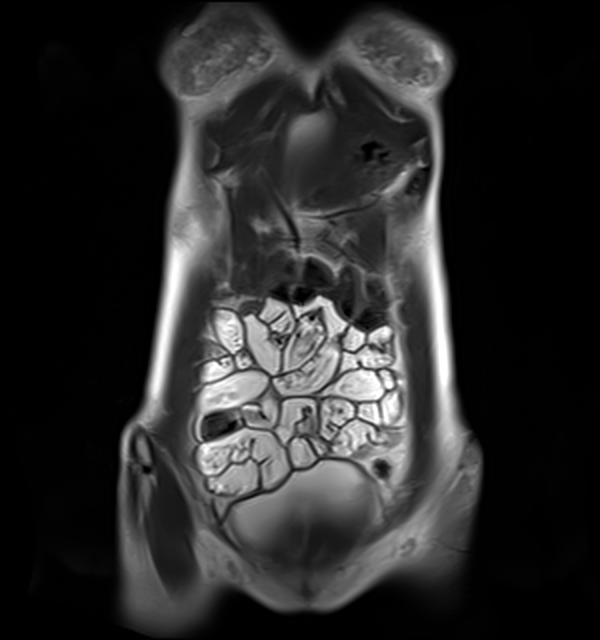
Bowel MRI (enterography), T2-weighted, coronal plane.
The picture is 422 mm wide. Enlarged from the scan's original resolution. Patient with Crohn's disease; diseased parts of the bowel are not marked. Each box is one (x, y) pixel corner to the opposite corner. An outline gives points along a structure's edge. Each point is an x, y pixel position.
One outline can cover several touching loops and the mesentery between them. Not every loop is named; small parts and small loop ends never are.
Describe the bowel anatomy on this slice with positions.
The stomach occupies outline 364,134 377,134 388,144 393,144 401,152 401,169 347,201 338,201 327,207 304,207 300,200 332,170 348,163 352,146.
The small intestine (jejunum and ileum) lies at box (192, 296) to (403, 495).
The transverse colon is seen at outline 276,250 287,250 298,262 308,256 319,258 334,272 344,266 353,266 373,276 383,288 383,319 373,325 360,325 346,317 329,295 316,297 311,305 294,305 271,293 265,297 236,295 232,291 236,260 242,254 257,254 265,258.
Sigmoid colon: box (372, 458) to (391, 481).